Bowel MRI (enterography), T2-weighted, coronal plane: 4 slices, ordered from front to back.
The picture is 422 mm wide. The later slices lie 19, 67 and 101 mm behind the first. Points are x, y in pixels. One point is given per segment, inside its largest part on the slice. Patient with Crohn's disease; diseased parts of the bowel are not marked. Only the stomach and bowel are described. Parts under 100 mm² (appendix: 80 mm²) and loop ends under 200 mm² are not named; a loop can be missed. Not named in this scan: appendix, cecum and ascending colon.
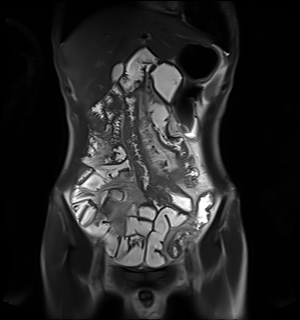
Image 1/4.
Stomach (195, 61), small intestine (jejunum and ileum) (187, 203), transverse colon (162, 187), sigmoid colon (204, 202).
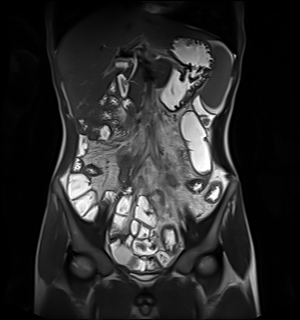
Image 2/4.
Stomach (195, 55), small intestine (jejunum and ileum) (75, 193), transverse colon (200, 155), descending colon (207, 118), sigmoid colon (169, 242).
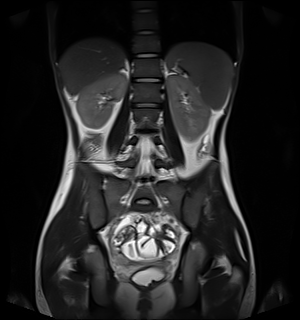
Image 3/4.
Small intestine (jejunum and ileum) (124, 222), descending colon (202, 151), sigmoid colon (167, 229), rectum (145, 277).
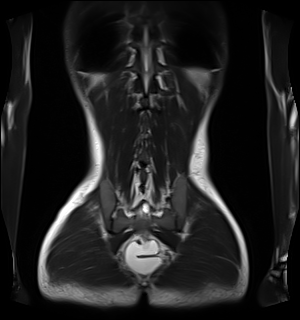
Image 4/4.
Rectum (141, 256).
In order along the tract: stomach (images 1 and 2); small intestine (jejunum and ileum) (images 1, 2 and 3); transverse colon (images 1 and 2); descending colon (images 2 and 3); sigmoid colon (images 1, 2 and 3); rectum (images 3 and 4).